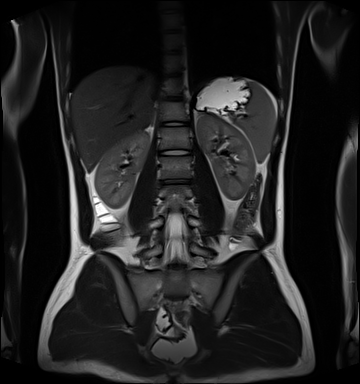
Magnetic resonance enterography at 3 T, coronal T2 HASTE.
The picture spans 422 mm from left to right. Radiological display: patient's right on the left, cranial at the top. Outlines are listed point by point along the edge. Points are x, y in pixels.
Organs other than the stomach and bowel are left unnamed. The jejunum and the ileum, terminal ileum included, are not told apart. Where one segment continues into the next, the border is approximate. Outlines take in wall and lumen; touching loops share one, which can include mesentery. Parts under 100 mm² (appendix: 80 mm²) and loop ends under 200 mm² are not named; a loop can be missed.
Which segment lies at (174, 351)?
Rectum.
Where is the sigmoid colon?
Outline (171, 312) (174, 313) (176, 318) (183, 325) (193, 331) (192, 335) (185, 335) (182, 333) (182, 331) (174, 324) (170, 318).
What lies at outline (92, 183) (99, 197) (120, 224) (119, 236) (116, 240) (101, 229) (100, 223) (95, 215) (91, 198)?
Ascending colon.
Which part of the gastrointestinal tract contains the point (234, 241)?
Descending colon.
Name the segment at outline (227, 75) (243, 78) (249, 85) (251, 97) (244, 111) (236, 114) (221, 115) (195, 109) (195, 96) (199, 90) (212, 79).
Stomach.
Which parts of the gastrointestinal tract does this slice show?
Seen on this image: the stomach to the left of the midline, the small intestine, the ascending colon to the right of the midline, the descending colon to the left of the midline, the sigmoid colon and the rectum.